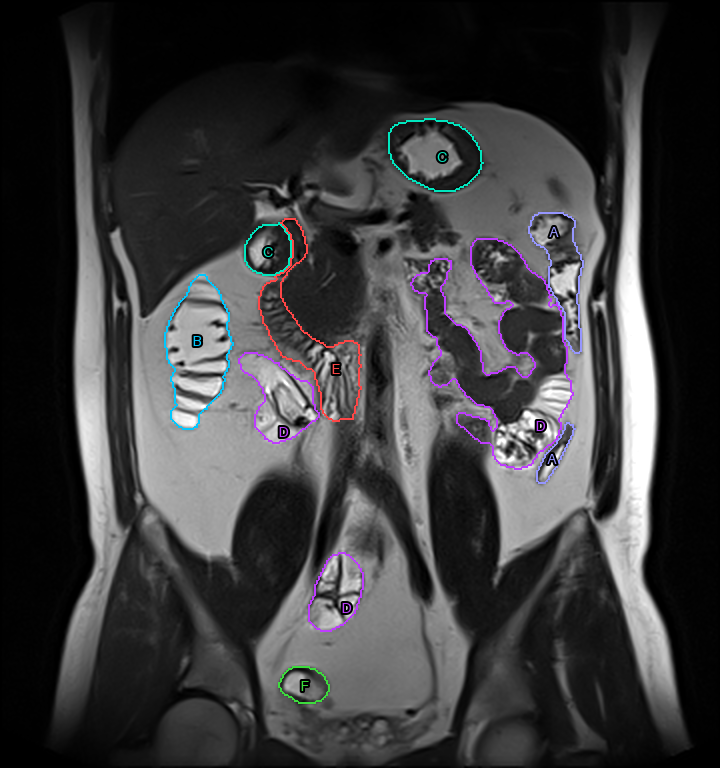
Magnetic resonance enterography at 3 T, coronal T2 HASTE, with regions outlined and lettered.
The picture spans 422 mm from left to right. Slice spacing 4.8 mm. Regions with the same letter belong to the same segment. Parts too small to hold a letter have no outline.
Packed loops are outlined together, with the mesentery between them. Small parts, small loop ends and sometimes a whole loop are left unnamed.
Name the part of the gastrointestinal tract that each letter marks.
A: descending colon
B: ascending colon
C: stomach
D: jejunum/ileum
E: duodenum
F: sigmoid colon